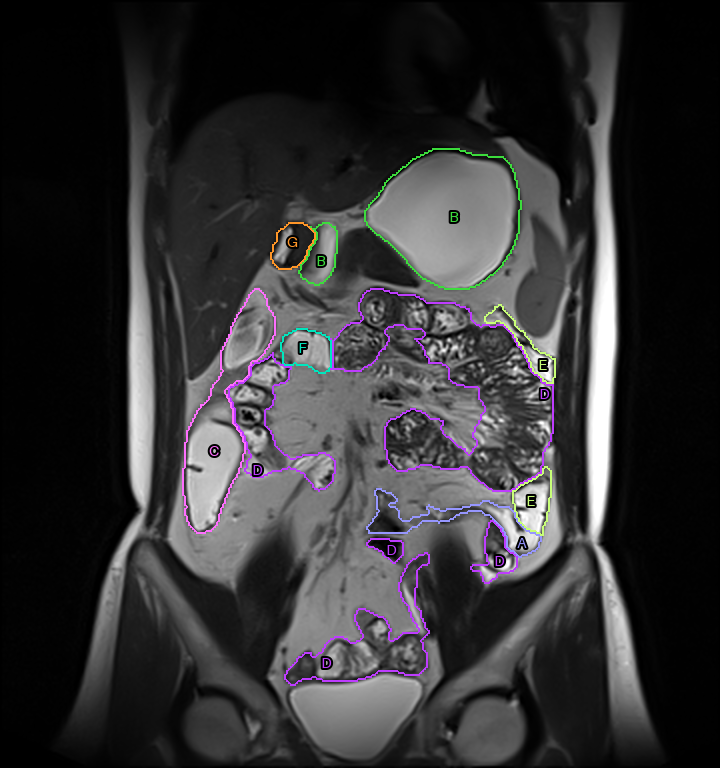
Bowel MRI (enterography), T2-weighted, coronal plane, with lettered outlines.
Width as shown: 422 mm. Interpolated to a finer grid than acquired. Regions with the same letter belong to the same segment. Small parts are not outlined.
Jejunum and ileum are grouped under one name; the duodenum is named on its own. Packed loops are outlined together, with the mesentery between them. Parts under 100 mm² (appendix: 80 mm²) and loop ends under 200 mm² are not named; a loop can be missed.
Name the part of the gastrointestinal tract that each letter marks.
A: sigmoid colon
B: stomach
C: ascending colon
D: small bowel
E: descending colon
F: transverse colon
G: duodenum